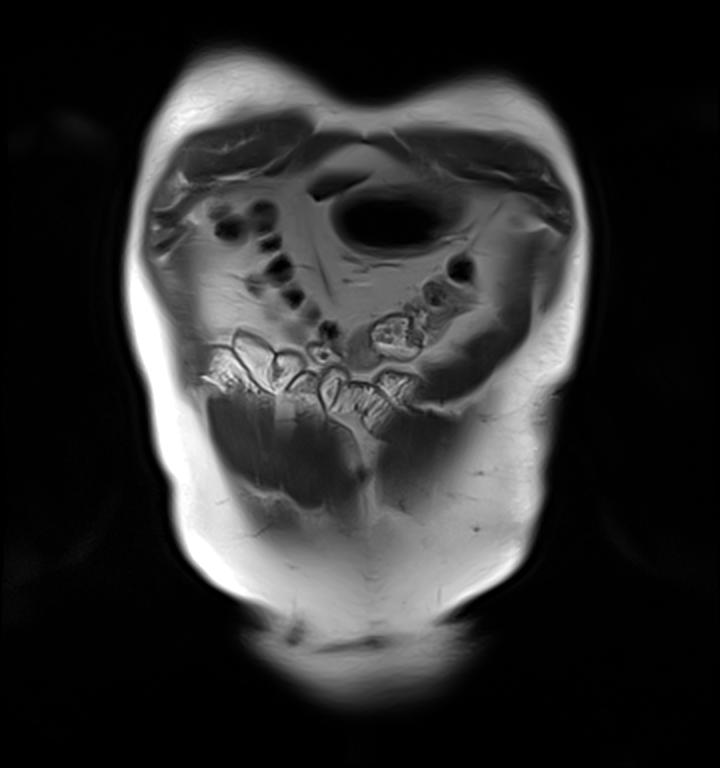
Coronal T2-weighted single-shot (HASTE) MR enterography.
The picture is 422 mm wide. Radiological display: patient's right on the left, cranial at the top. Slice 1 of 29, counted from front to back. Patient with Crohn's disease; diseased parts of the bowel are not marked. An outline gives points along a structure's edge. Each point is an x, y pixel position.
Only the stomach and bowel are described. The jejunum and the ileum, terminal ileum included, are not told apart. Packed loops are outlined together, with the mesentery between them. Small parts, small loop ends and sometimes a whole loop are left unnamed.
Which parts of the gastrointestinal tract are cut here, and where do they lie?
The stomach is seen at outline (402, 184) (457, 184) (463, 190) (461, 221) (441, 236) (437, 247) (376, 253) (356, 249) (338, 235) (332, 219) (338, 204) (366, 188).
The small bowel is seen at outline (240, 328) (259, 336) (274, 350) (289, 348) (304, 356) (307, 352) (318, 362) (341, 358) (341, 365) (356, 380) (371, 380) (380, 370) (395, 368) (413, 374) (417, 381) (405, 401) (393, 404) (387, 423) (377, 435) (362, 425) (355, 411) (340, 415) (334, 423) (323, 411) (300, 413) (287, 395) (254, 395) (243, 389) (220, 391) (206, 379) (210, 358) (214, 348) (229, 344).
The transverse colon appears in 4 parts: outline (260, 198) (267, 198) (277, 206) (277, 221) (269, 235) (250, 233) (237, 243) (216, 237) (212, 221) (214, 210) (225, 208) (232, 214) (245, 214) (252, 202); outline (280, 252) (287, 254) (293, 264) (289, 283) (303, 292) (303, 301) (297, 307) (290, 307) (282, 297) (282, 288) (274, 287) (264, 277) (268, 260); outline (308, 304) (315, 306) (317, 319) (313, 325) (307, 326) (305, 339) (296, 343) (290, 335) (290, 330) (294, 320); outline (458, 252) (467, 252) (477, 264) (471, 285) (453, 286) (454, 292) (463, 292) (469, 298) (469, 307) (449, 323) (442, 323) (437, 339) (419, 357) (398, 361) (388, 355) (373, 371) (362, 371) (348, 367) (341, 357) (318, 361) (308, 355) (308, 342) (316, 337) (320, 320) (326, 316) (331, 316) (341, 328) (339, 349) (343, 352) (356, 328) (392, 312) (405, 312) (410, 306) (433, 308) (424, 301) (422, 286) (432, 278) (445, 278) (446, 262).